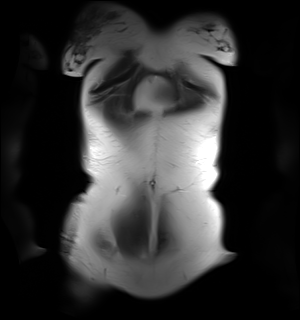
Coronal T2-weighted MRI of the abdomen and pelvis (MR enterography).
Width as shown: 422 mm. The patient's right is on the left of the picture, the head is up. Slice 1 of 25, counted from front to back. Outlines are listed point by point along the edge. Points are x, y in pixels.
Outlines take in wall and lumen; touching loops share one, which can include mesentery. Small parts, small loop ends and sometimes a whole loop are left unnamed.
None of the segments from stomach to rectum is seen here.